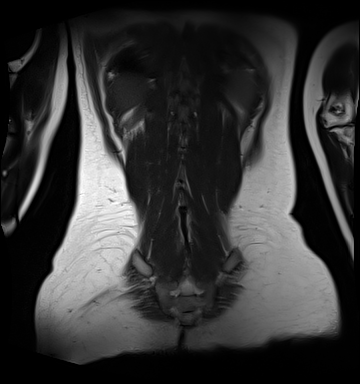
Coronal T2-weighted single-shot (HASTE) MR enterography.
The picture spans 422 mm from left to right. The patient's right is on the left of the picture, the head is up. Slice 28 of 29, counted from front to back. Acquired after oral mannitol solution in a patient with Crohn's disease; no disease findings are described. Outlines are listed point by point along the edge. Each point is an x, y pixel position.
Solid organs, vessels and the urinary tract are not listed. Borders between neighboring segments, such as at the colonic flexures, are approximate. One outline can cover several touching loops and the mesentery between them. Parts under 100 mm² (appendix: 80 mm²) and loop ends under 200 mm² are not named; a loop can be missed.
No stomach, small bowel, colon or rectum is identified on this slice.